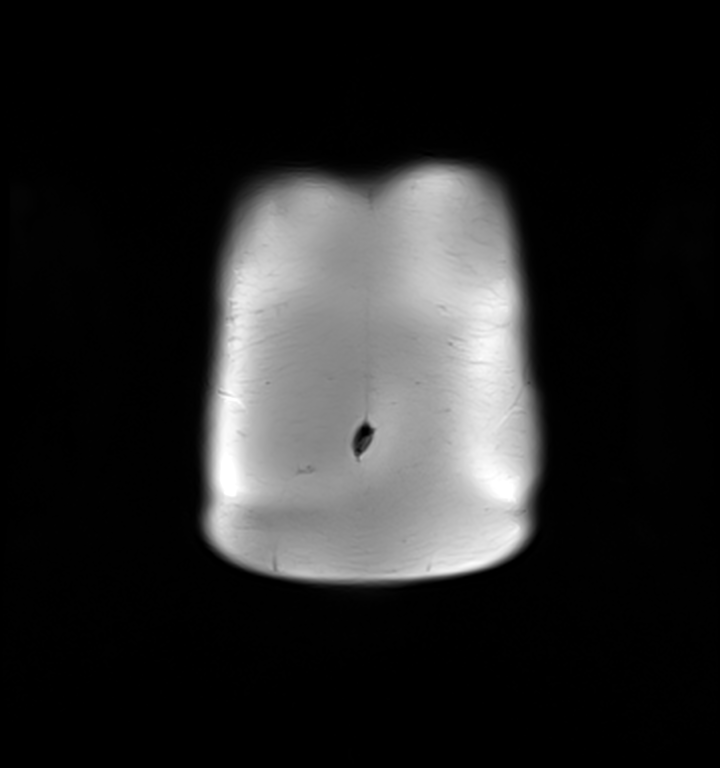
MR enterography, coronal T2-weighted HASTE.
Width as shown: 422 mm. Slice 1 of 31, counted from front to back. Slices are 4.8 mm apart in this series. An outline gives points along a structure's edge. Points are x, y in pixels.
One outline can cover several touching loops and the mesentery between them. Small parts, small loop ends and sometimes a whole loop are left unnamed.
No stomach, small bowel, colon or rectum is identified on this slice.